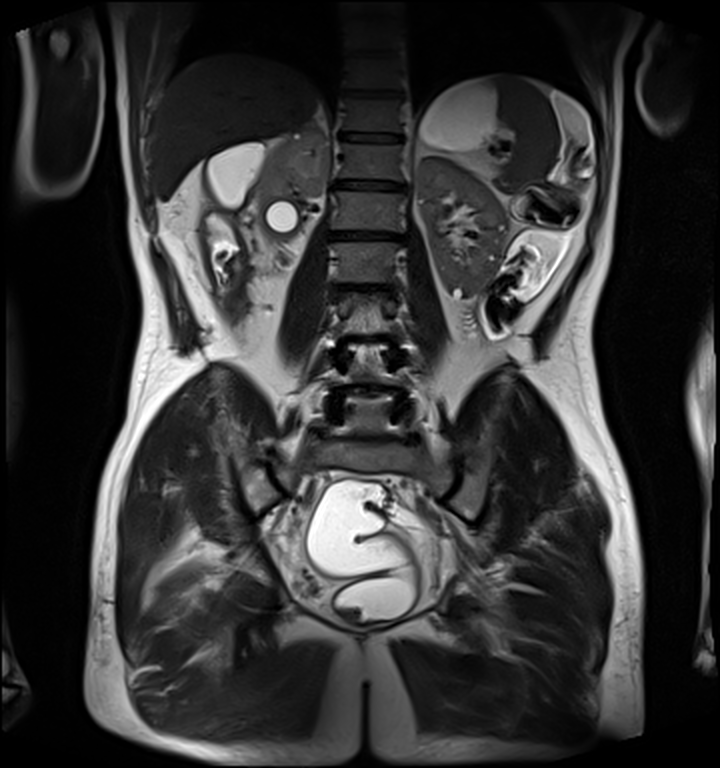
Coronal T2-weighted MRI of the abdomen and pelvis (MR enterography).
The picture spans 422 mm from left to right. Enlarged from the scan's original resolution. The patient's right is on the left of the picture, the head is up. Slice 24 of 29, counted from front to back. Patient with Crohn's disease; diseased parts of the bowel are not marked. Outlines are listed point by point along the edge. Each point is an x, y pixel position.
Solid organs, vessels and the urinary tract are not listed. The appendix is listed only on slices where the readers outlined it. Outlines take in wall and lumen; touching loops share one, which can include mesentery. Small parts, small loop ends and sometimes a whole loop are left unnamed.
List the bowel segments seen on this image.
Seen on this image: the stomach to the left of the midline, the ascending colon to the right of the midline, the descending colon to the left of the midline, the sigmoid colon and the rectum.
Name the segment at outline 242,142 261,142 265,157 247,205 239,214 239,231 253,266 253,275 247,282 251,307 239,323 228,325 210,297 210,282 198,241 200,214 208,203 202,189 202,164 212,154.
Ascending colon.
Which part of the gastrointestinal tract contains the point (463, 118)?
Stomach.
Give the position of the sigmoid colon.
Outline 340,478 379,480 393,488 415,516 419,531 408,535 403,527 386,521 381,511 351,497 324,499 316,505 324,488.
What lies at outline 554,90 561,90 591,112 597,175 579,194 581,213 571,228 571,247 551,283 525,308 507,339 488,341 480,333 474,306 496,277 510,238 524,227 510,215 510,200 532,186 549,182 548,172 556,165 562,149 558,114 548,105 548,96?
Descending colon.
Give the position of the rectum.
Outline 338,498 351,498 381,512 387,522 385,529 411,548 419,568 419,599 407,615 389,623 360,627 334,613 330,605 334,592 352,580 320,575 306,557 304,536 316,506.